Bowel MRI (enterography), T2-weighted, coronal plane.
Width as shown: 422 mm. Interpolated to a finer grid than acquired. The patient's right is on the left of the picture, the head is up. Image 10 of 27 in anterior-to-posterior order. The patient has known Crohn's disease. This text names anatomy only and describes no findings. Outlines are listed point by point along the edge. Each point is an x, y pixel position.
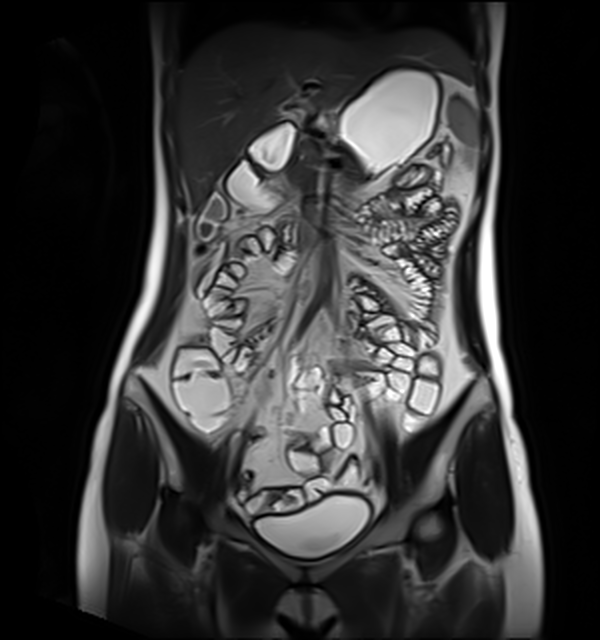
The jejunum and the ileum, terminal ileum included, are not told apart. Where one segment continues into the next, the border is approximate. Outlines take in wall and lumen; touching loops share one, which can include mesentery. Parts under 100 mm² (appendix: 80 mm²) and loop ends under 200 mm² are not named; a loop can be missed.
Stomach and bowel:
- Stomach: outline (244, 156) (269, 172) (269, 183) (283, 196) (283, 203) (269, 215) (248, 211) (224, 191) (224, 176); outline (392, 66) (425, 68) (441, 80) (443, 99) (439, 123) (435, 135) (415, 155) (399, 167) (372, 179) (364, 173) (352, 150) (338, 137) (336, 122) (340, 108) (376, 74)
- Duodenum: outline (280, 120) (293, 120) (299, 128) (299, 137) (289, 163) (281, 171) (270, 173) (246, 155) (246, 146) (256, 134); outline (286, 216) (299, 220) (299, 247) (286, 247) (276, 233) (276, 224)
- Jejunum/ileum: outline (264, 224) (275, 226) (275, 233) (286, 248) (297, 248) (297, 261) (287, 277) (274, 273) (269, 255) (262, 255) (247, 264) (247, 275) (233, 294) (249, 300) (239, 339) (243, 340) (252, 328) (268, 320) (273, 320) (273, 331) (259, 346) (257, 369) (251, 375) (238, 375) (229, 365) (224, 365) (210, 347) (206, 335) (210, 320) (200, 300) (204, 299) (214, 272) (226, 261) (234, 242) (244, 234) (253, 234); outline (410, 164) (423, 164) (429, 170) (429, 183) (439, 190) (442, 198) (455, 198) (461, 210) (459, 225) (449, 238) (449, 257) (443, 276) (445, 287) (439, 298) (441, 307) (437, 314) (439, 339) (433, 347) (415, 356) (413, 379) (407, 393) (397, 403) (390, 403) (377, 413) (372, 413) (365, 405) (357, 408) (353, 424) (355, 439) (345, 450) (347, 457) (343, 467) (331, 480) (331, 491) (297, 511) (262, 511) (252, 515) (236, 499) (242, 470) (253, 472) (252, 492) (266, 486) (301, 484) (304, 478) (286, 463) (286, 444) (296, 432) (313, 434) (318, 428) (332, 423) (321, 395) (310, 393) (303, 411) (296, 407) (296, 396) (284, 381) (290, 358) (297, 356) (302, 368) (321, 366) (328, 378) (337, 372) (337, 387) (346, 394) (351, 394) (356, 387) (354, 370) (368, 365) (362, 344) (350, 333) (346, 321) (352, 297) (346, 285) (348, 274) (357, 272) (379, 286) (400, 314) (410, 305) (410, 290) (398, 266) (382, 255) (375, 245) (368, 243) (350, 219) (362, 202) (383, 192) (390, 185) (392, 176)
- Ascending colon: outline (196, 334) (207, 338) (209, 347) (221, 360) (233, 394) (227, 421) (209, 435) (190, 425) (186, 414) (176, 407) (170, 395) (168, 370) (172, 354) (178, 344)
- Transverse colon: outline (216, 188) (231, 206) (231, 215) (223, 224) (223, 237) (229, 242) (229, 253) (213, 272) (203, 299) (198, 301) (192, 281) (192, 224) (208, 194); outline (436, 142) (443, 142) (443, 145) (437, 157) (428, 161) (424, 156) (430, 146)
- Descending colon: outline (428, 352) (441, 358) (443, 369) (439, 377) (422, 375) (416, 371) (416, 360); outline (444, 142) (453, 146) (453, 157) (449, 167) (443, 172) (441, 185) (436, 187) (432, 183) (434, 170) (430, 167) (430, 160) (438, 157)
- Sigmoid colon: outline (352, 454) (359, 456) (361, 473) (373, 484) (371, 491) (367, 493) (360, 493) (352, 489) (351, 485) (338, 491) (332, 485) (334, 476); outline (416, 372) (434, 378) (441, 376) (443, 391) (435, 411) (408, 433) (402, 429) (400, 418)